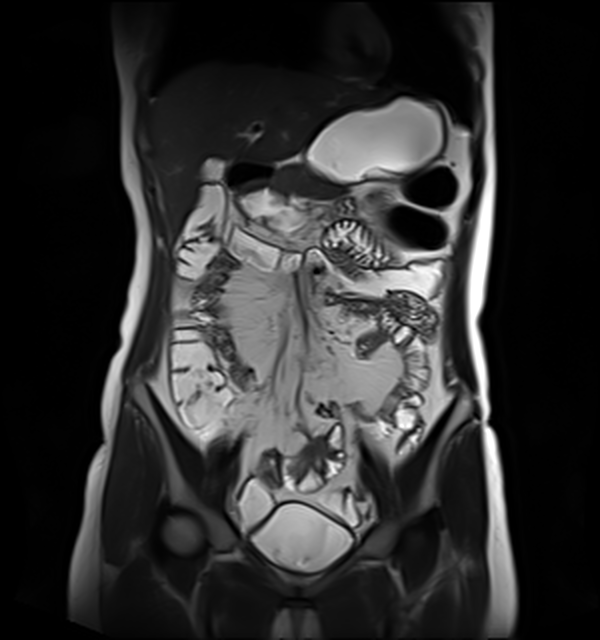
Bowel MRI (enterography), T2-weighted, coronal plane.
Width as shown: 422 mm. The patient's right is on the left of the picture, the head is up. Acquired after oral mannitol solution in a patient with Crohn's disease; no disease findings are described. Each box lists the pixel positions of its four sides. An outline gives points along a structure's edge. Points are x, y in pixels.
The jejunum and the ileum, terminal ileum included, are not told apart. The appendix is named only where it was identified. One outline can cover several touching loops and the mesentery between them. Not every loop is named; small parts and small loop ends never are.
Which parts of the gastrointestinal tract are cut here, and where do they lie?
The slice passes through the stomach on both sides, the small bowel on both sides, the cecum on the right side, the ascending colon on the right side, the transverse colon on both sides, the descending colon on the left side and the sigmoid colon.
The stomach appears in 2 parts: outline (240, 160) (269, 166) (269, 183) (274, 188) (321, 204) (327, 211) (309, 229) (291, 239) (246, 219) (236, 209) (234, 192) (224, 179) (224, 172); box left=302, top=94, right=447, bottom=185.
Small bowel, 4 separate parts: outline (222, 252) (241, 262) (241, 265) (231, 272) (223, 286) (223, 293) (219, 296) (223, 311) (217, 323) (229, 330) (239, 361) (255, 370) (257, 387) (247, 391) (242, 391) (230, 379) (226, 362) (216, 351) (210, 336) (201, 325) (194, 323) (190, 315) (190, 296) (194, 288) (210, 273) (212, 262); outline (330, 400) (337, 402) (339, 421) (345, 428) (345, 467) (315, 493) (298, 493) (283, 487) (274, 489) (271, 492) (275, 502) (273, 509) (261, 519) (251, 523) (244, 521) (236, 507) (236, 496) (244, 480) (256, 473) (260, 454) (268, 448) (277, 448) (284, 456) (295, 456) (310, 440) (323, 436) (338, 420) (320, 417) (316, 406); outline (346, 196) (355, 198) (355, 217) (373, 230) (377, 239) (393, 254) (395, 263) (350, 269) (334, 263) (318, 247) (324, 226) (334, 219) (330, 213) (332, 204); outline (340, 292) (370, 300) (383, 300) (392, 292) (409, 292) (422, 300) (429, 300) (439, 316) (435, 339) (427, 346) (431, 377) (421, 392) (421, 419) (401, 435) (374, 437) (362, 427) (350, 407) (357, 402) (366, 416) (373, 416) (404, 375) (404, 362) (389, 341) (382, 343) (367, 359) (358, 359) (354, 355) (356, 338) (369, 332) (374, 324) (355, 315) (342, 319) (340, 304) (330, 305) (326, 301) (328, 294).
The cecum lies at outline (228, 392) (233, 394) (229, 414) (231, 429) (211, 441) (200, 441) (182, 425) (176, 415) (176, 404) (183, 404) (202, 414) (213, 412).
The ascending colon appears in 2 parts: outline (178, 312) (185, 312) (194, 324) (205, 330) (227, 380) (229, 391) (219, 405) (207, 413) (194, 411) (183, 403) (174, 403) (168, 389) (166, 350) (172, 318); box left=174, top=184, right=227, bottom=283.
The transverse colon lies in 2 separate regions: outline (226, 216) (230, 222) (270, 244) (290, 252) (303, 252) (306, 248) (315, 246) (334, 264) (350, 270) (403, 266) (416, 256) (439, 256) (445, 262) (445, 275) (439, 293) (433, 299) (422, 299) (409, 291) (392, 291) (385, 297) (376, 299) (357, 293) (346, 293) (333, 273) (321, 263) (307, 259) (291, 271) (264, 273) (253, 265) (234, 259) (225, 251) (220, 253) (220, 230); outline (434, 166) (451, 168) (459, 182) (455, 201) (447, 209) (435, 212) (447, 222) (449, 237) (447, 243) (435, 251) (406, 251) (380, 233) (364, 211) (364, 196) (370, 190) (381, 188) (401, 200) (402, 184).
The descending colon lies at outline (420, 420) (425, 422) (425, 427) (419, 443) (411, 451) (396, 455) (396, 442) (400, 436) (411, 430).
The sigmoid colon occupies box left=322, top=488, right=357, bottom=523.